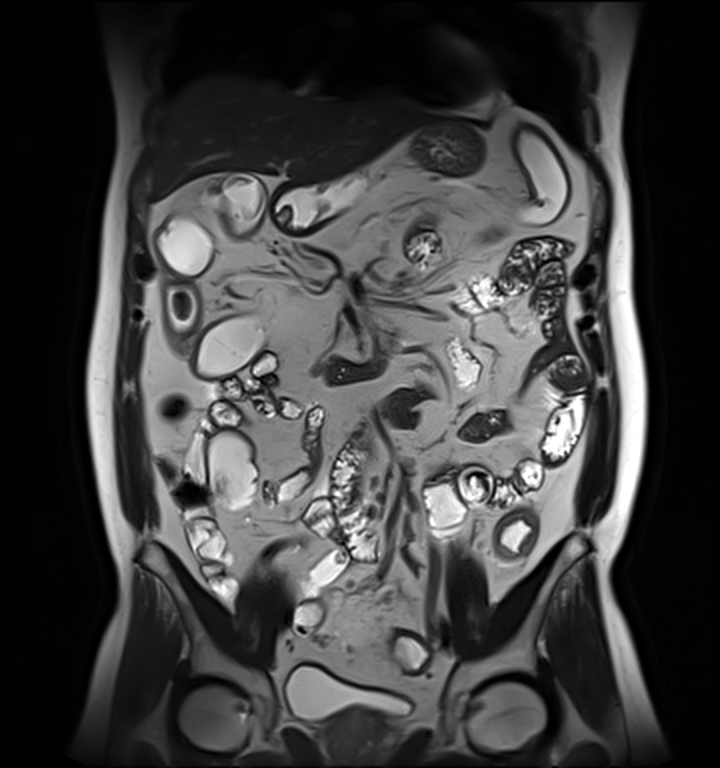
Bowel MRI (enterography), T2-weighted, coronal plane.
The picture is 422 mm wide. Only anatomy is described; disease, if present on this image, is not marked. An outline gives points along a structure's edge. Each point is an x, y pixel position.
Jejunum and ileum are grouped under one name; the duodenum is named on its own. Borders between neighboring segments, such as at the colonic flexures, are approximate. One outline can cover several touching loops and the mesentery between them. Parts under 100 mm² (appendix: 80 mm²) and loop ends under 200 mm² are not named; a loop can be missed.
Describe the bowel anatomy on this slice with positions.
The stomach lies in 2 separate regions: outline (356, 170) (367, 174) (369, 189) (357, 205) (315, 233) (292, 237) (270, 221) (270, 196) (278, 184) (290, 180) (321, 182); outline (444, 118) (467, 120) (485, 140) (485, 161) (467, 177) (444, 177) (424, 171) (408, 155) (414, 136) (428, 124).
The duodenum is seen at outline (376, 346) (383, 348) (385, 369) (373, 379) (363, 383) (328, 385) (321, 375) (312, 373) (312, 368) (320, 360) (332, 356) (345, 358) (354, 364) (367, 362).
Small intestine, 6 separate parts: outline (264, 348) (273, 350) (279, 358) (279, 385) (275, 390) (278, 396) (289, 396) (304, 406) (319, 404) (325, 408) (321, 430) (323, 459) (317, 472) (320, 480) (328, 477) (338, 450) (352, 432) (362, 424) (373, 430) (373, 445) (361, 466) (359, 493) (379, 510) (375, 529) (383, 555) (377, 563) (352, 563) (323, 592) (327, 615) (323, 625) (309, 637) (298, 637) (290, 631) (292, 610) (300, 599) (300, 582) (334, 547) (334, 542) (318, 537) (300, 521) (307, 495) (272, 507) (258, 493) (253, 503) (241, 511) (230, 511) (213, 502) (217, 525) (233, 554) (231, 573) (239, 580) (239, 591) (233, 599) (220, 599) (206, 585) (198, 560) (186, 543) (178, 507) (203, 508) (214, 495) (209, 483) (198, 483) (190, 475) (188, 451) (198, 420) (208, 405) (206, 382) (245, 368), minus the area inside outline (242, 402) (247, 402) (266, 420) (301, 418) (301, 449) (307, 456) (307, 463) (277, 481) (260, 481) (256, 446) (242, 429) (248, 423) (248, 416) (240, 407); outline (418, 384) (429, 386) (435, 397) (417, 406) (421, 414) (417, 427) (396, 429) (385, 421) (379, 427) (374, 425) (374, 410) (390, 392); outline (434, 226) (441, 238) (443, 259) (429, 279) (420, 279) (416, 268) (406, 261) (406, 242); outline (542, 234) (575, 244) (575, 251) (565, 260) (567, 293) (563, 315) (573, 347) (585, 364) (587, 415) (583, 433) (569, 459) (545, 472) (543, 485) (537, 491) (513, 507) (482, 505) (470, 509) (459, 531) (447, 541) (438, 541) (428, 531) (420, 497) (422, 482) (428, 476) (442, 466) (468, 462) (479, 462) (494, 474) (507, 476) (518, 460) (538, 455) (550, 411) (544, 401) (546, 380) (538, 375) (523, 391) (520, 389) (532, 354) (544, 343) (540, 322) (528, 305) (530, 296) (518, 295) (501, 309) (477, 317) (454, 311) (450, 300) (454, 288) (470, 276) (497, 276) (514, 242); outline (452, 336) (461, 338) (481, 362) (479, 381) (471, 389) (456, 387) (446, 357) (446, 342); outline (494, 408) (509, 412) (513, 422) (509, 433) (496, 435) (485, 443) (468, 443) (458, 437) (458, 428) (474, 412).
The cecum is seen at outline (160, 456) (167, 458) (180, 474) (193, 476) (195, 483) (203, 486) (209, 496) (207, 505) (182, 507) (174, 503) (174, 486) (154, 467).
The ascending colon lies in 2 separate regions: outline (170, 394) (181, 394) (187, 400) (187, 411) (179, 421) (166, 421) (158, 411) (162, 398); outline (244, 174) (253, 174) (265, 184) (269, 211) (255, 235) (232, 239) (224, 233) (216, 215) (216, 198) (206, 190) (220, 178).
The transverse colon lies in 2 separate regions: outline (168, 214) (195, 218) (215, 238) (215, 259) (195, 280) (203, 302) (201, 325) (205, 328) (228, 314) (255, 314) (265, 326) (267, 341) (259, 353) (245, 367) (217, 379) (196, 379) (190, 366) (164, 343) (160, 294) (166, 272) (156, 255) (152, 236); outline (522, 120) (537, 124) (553, 140) (571, 178) (567, 209) (557, 221) (543, 227) (524, 225) (514, 217) (516, 208) (528, 197) (526, 178) (510, 151) (510, 134).
The sigmoid colon lies in 2 separate regions: outline (394, 628) (413, 630) (431, 646) (431, 665) (421, 675) (404, 675) (388, 657) (386, 640); outline (520, 508) (537, 516) (537, 541) (525, 557) (504, 561) (494, 553) (494, 528) (508, 512).